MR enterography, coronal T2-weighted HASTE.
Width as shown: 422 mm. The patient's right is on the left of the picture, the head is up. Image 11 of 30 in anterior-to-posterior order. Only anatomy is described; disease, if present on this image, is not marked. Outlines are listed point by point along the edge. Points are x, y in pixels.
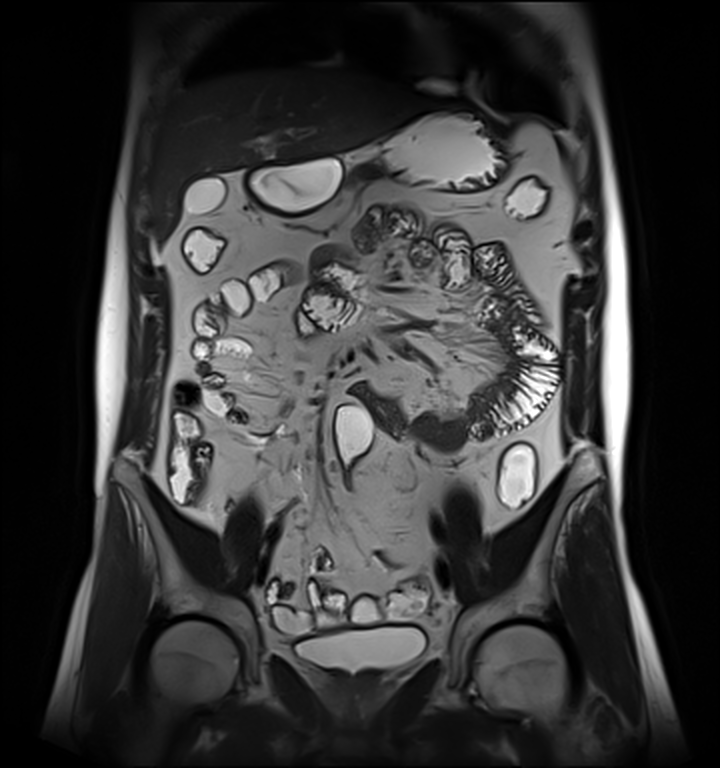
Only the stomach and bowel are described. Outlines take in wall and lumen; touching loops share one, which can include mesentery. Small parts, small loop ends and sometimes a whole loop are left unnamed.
Stomach, 2 separate parts: outline 316,156 337,156 345,164 339,193 317,211 301,217 282,217 264,211 244,193 242,178 250,168 262,162 297,162; outline 434,110 475,110 493,120 499,139 511,156 507,177 477,193 446,193 392,181 376,159 380,142 416,116.
Small bowel, 5 separate parts: outline 280,258 299,264 301,279 280,289 269,301 254,305 245,317 230,317 223,332 245,338 253,346 251,357 216,355 211,360 213,369 227,378 227,389 235,394 237,405 249,414 245,425 230,423 214,417 200,405 202,388 190,355 194,339 190,316 194,306 213,294 226,278 245,278 252,270; outline 200,440 213,444 215,450 213,463 207,475 198,467 192,451; outline 280,424 283,424 291,434 291,439 293,440 291,445 283,441 274,441 265,449 258,451 244,439 244,436 250,432 254,434 269,434; outline 318,546 323,546 331,554 335,564 329,573 321,576 323,583 343,590 350,598 360,592 385,596 383,615 387,621 373,625 342,625 299,637 282,635 270,625 264,590 274,576 295,584 288,604 300,610 310,607 306,597 306,580 310,575 308,562; outline 372,204 407,206 423,214 428,228 438,220 449,220 467,230 476,244 501,240 509,248 521,281 549,324 547,335 557,346 563,364 559,389 543,413 525,429 487,441 468,441 457,453 442,455 409,437 392,439 376,425 372,410 348,395 348,388 363,380 380,396 397,400 408,420 426,410 435,412 442,420 451,420 464,413 468,396 478,386 491,382 502,369 496,344 476,319 482,303 480,286 474,283 465,291 444,291 440,287 440,260 425,269 414,269 408,263 403,239 386,239 377,244 373,253 355,254 355,267 363,274 365,283 357,292 363,309 351,325 335,333 298,337 292,312 308,283 310,252 320,244 339,244 353,252 350,232.
The cecum occupies outline 168,446 191,448 193,459 205,476 205,493 193,507 178,505 168,491.
The ascending colon occupies outline 178,380 191,380 201,390 197,415 203,424 203,437 193,447 168,445 170,392.
The transverse colon appears in 2 parts: outline 192,226 207,226 227,240 219,261 205,275 194,273 180,253 180,240; outline 526,174 539,176 551,188 551,197 547,209 539,217 516,221 504,213 502,200 510,186.
The descending colon is seen at outline 516,440 525,440 537,450 539,479 535,495 525,505 508,509 496,497 496,464 500,452.
Sigmoid colon, 2 separate parts: outline 346,402 365,406 375,420 373,445 349,472 351,489 344,485 344,472 332,441 334,410; outline 412,576 423,576 431,584 433,603 429,613 415,621 388,621 384,615 386,594 400,580.